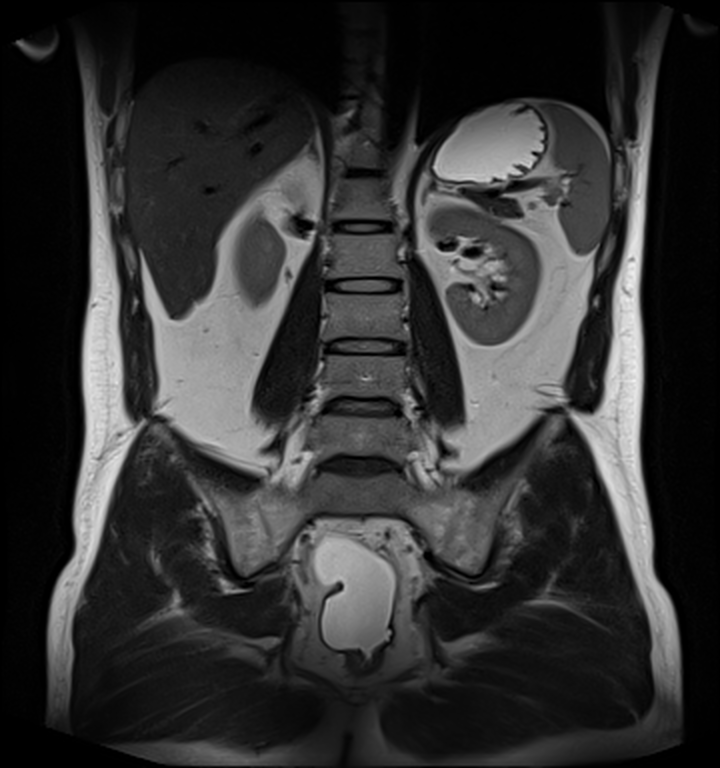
Coronal T2-weighted single-shot (HASTE) MR enterography.
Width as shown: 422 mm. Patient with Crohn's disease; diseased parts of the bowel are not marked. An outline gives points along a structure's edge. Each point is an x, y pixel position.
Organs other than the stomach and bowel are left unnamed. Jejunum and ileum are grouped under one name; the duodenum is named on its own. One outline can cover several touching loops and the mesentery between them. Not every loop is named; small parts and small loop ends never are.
The stomach occupies outline (508, 100) (529, 104) (543, 116) (547, 149) (541, 161) (525, 175) (503, 183) (474, 185) (436, 179) (430, 171) (430, 160) (454, 124) (472, 110).
The sigmoid colon lies at outline (330, 532) (363, 540) (385, 559) (365, 579) (342, 583) (328, 591) (314, 579) (310, 556) (316, 542).
The rectum lies at outline (382, 560) (389, 560) (399, 574) (399, 597) (393, 618) (395, 637) (377, 669) (354, 675) (346, 667) (344, 656) (328, 649) (318, 637) (320, 604) (326, 592) (371, 576).